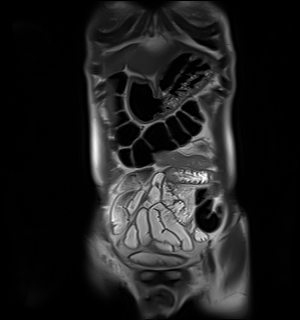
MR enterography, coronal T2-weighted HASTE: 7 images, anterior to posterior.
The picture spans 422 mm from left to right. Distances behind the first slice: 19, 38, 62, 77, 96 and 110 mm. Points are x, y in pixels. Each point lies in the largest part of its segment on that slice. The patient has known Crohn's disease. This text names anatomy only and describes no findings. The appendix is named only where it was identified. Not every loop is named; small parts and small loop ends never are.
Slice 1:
Stomach (187, 74), small bowel (204, 177), transverse colon (136, 148), sigmoid colon (208, 217).
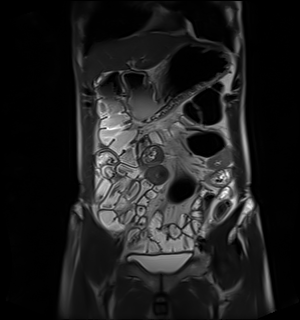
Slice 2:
Stomach (193, 66), small bowel (224, 193), transverse colon (116, 132), sigmoid colon (208, 143).
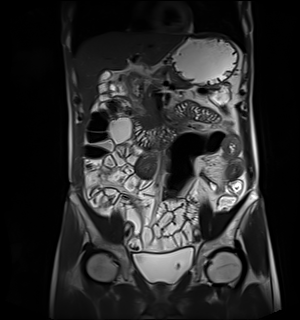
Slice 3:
Stomach (203, 61), duodenum (156, 139), small bowel (137, 227), ascending colon (97, 144), transverse colon (120, 131), descending colon (221, 98), sigmoid colon (183, 152).
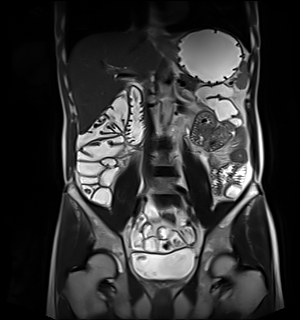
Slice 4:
Stomach (212, 56), duodenum (134, 133), small bowel (241, 172), cecum (91, 168), ascending colon (100, 142), descending colon (217, 98), sigmoid colon (232, 190).
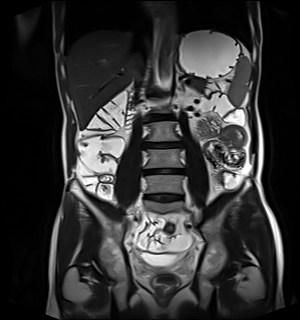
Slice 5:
Stomach (209, 54), duodenum (131, 110), small bowel (211, 147), cecum (108, 164), ascending colon (98, 138), descending colon (213, 100), sigmoid colon (230, 184), rectum (165, 284).
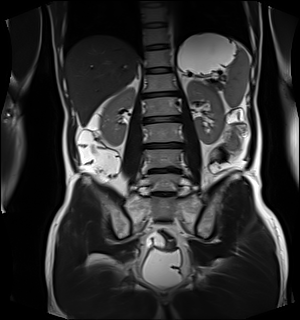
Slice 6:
Stomach (202, 54), small bowel (156, 242), cecum (102, 170), ascending colon (90, 146), descending colon (222, 157), sigmoid colon (170, 240), rectum (161, 268).
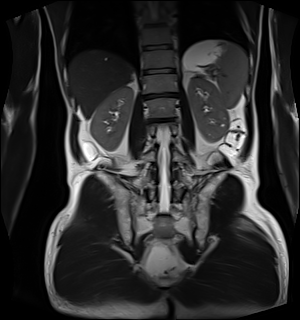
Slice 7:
Stomach (197, 57), cecum (109, 160), ascending colon (89, 150), descending colon (234, 140), rectum (161, 260).
Summary: stomach (slices 1, 2, 3, 4, 5, 6 and 7); duodenum (slices 3, 4 and 5); small bowel (slices 1, 2, 3, 4, 5 and 6); cecum (slices 4, 5, 6 and 7); ascending colon (slices 3, 4, 5, 6 and 7); transverse colon (slices 1, 2 and 3); descending colon (slices 3, 4, 5, 6 and 7); sigmoid colon (slices 1, 2, 3, 4, 5 and 6); rectum (slices 5, 6 and 7).